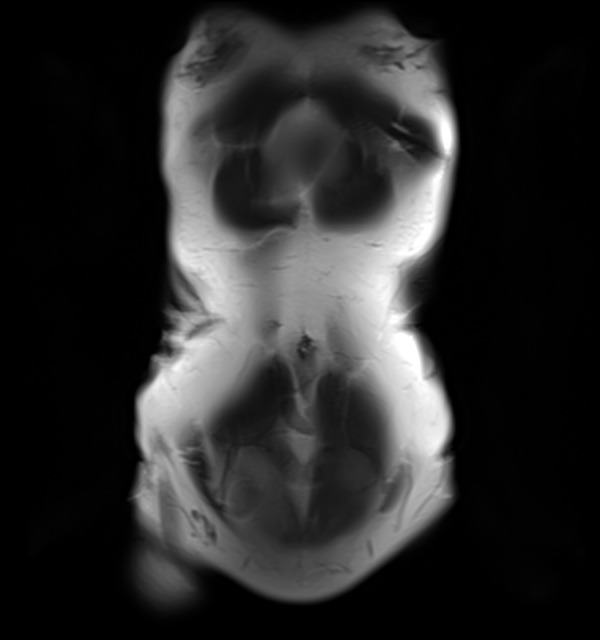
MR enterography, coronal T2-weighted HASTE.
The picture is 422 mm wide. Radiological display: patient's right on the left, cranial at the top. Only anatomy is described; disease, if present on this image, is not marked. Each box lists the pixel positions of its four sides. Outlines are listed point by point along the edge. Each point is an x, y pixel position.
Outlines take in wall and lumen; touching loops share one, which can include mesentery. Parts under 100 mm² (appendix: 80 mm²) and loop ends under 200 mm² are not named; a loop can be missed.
The slice passes through the small intestine.
The small intestine lies at box left=266, top=442, right=301, bottom=479.